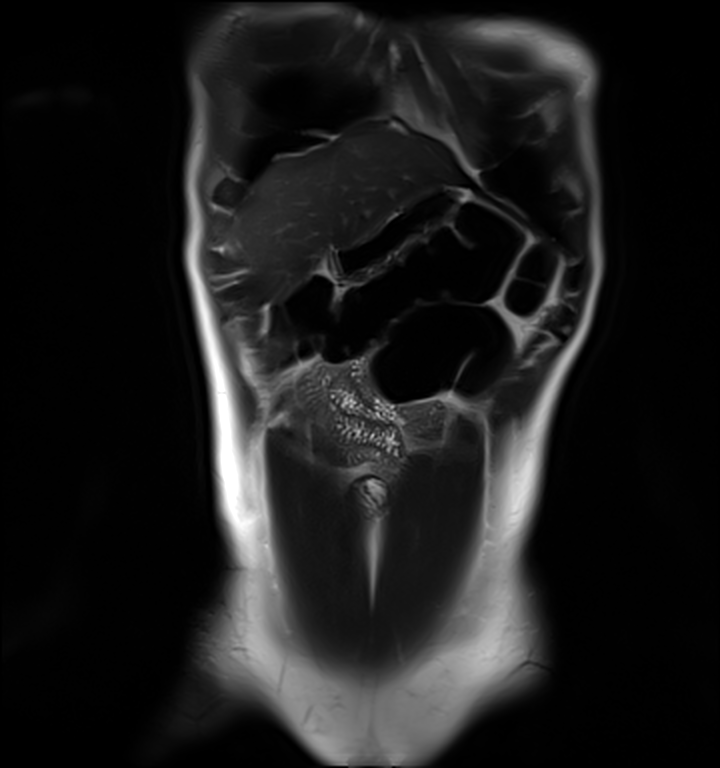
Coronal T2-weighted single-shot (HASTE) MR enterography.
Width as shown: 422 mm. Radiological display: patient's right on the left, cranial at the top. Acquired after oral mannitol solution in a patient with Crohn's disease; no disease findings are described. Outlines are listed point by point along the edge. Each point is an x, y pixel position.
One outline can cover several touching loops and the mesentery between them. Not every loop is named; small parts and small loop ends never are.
The slice passes through the stomach, the small bowel on both sides, the transverse colon on both sides, the descending colon on the left side and the sigmoid colon.
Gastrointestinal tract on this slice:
- Stomach: outline (438, 188) (455, 192) (457, 205) (433, 233) (361, 281) (338, 283) (330, 277) (330, 256) (334, 252) (371, 236) (388, 218)
- Small bowel: outline (368, 352) (373, 354) (371, 379) (377, 393) (386, 400) (398, 406) (439, 400) (449, 410) (447, 427) (439, 441) (414, 443) (405, 438) (408, 454) (423, 452) (429, 454) (431, 461) (398, 473) (389, 482) (385, 507) (377, 513) (362, 509) (350, 493) (350, 484) (362, 474) (385, 476) (388, 470) (379, 463) (344, 467) (310, 453) (306, 438) (294, 437) (294, 412) (282, 401) (282, 396) (302, 378) (318, 370) (341, 372) (353, 368) (354, 360)
- Transverse colon: outline (468, 200) (485, 204) (517, 222) (527, 238) (499, 293) (489, 303) (428, 303) (396, 321) (365, 355) (343, 363) (330, 363) (321, 355) (314, 355) (285, 369) (272, 371) (268, 367) (266, 344) (272, 308) (302, 280) (312, 274) (327, 276) (339, 296) (379, 274) (438, 228) (453, 228) (460, 204)
- Descending colon: outline (536, 244) (555, 254) (557, 267) (543, 305) (531, 317) (520, 317) (504, 307) (504, 294) (520, 256)
- Sigmoid colon: outline (472, 302) (487, 304) (509, 326) (515, 350) (513, 365) (483, 393) (460, 393) (446, 387) (413, 401) (386, 397) (372, 379) (372, 350) (400, 320) (428, 304) (467, 306)